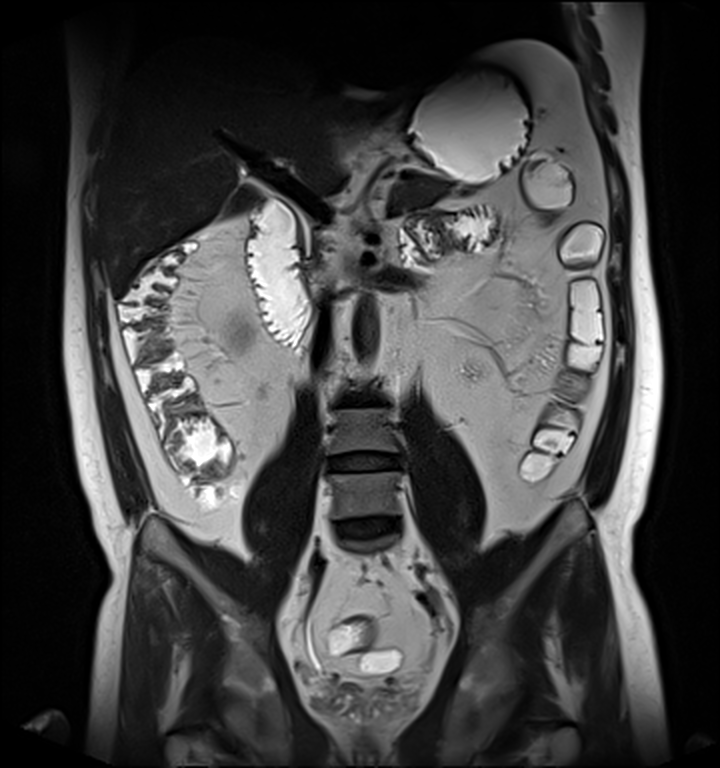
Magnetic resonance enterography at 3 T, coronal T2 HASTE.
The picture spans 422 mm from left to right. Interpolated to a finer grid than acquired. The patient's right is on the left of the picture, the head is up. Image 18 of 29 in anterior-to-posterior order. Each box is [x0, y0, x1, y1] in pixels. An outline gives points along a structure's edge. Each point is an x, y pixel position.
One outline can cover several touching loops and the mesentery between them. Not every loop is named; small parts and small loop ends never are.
This slice shows the stomach to the left of the midline, the duodenum, the small bowel on both sides of the midline, the cecum to the right of the midline, the ascending colon to the right of the midline, the transverse colon to the right of the midline, the descending colon to the left of the midline and the sigmoid colon.
Stomach: box [400, 58, 533, 187].
The duodenum appears in 2 parts: box [244, 198, 313, 351]; outline 406,220 411,220 409,233 417,254 417,263 411,267 402,263 398,251 398,234.
Small bowel, 2 separate parts: outline 238,470 247,474 247,483 241,491 235,497 226,495 215,507 202,511 190,490 197,492 204,486 217,486; box [410, 204, 501, 269].
The cecum is seen at outline 228,436 235,450 231,473 197,491 180,483 162,453 162,448 181,444 190,456 199,458 223,446.
The ascending colon lies at outline 146,268 179,270 179,287 169,300 169,337 187,373 195,378 205,409 227,432 223,445 199,457 190,455 181,443 160,447 120,341 114,304.
Transverse colon: box [148, 238, 197, 269].
The descending colon lies in 2 separate regions: box [518, 156, 575, 217]; outline 578,220 595,220 607,232 601,261 591,272 601,290 607,337 591,391 579,406 583,427 575,445 547,479 528,483 518,475 518,462 530,447 530,432 540,410 554,397 552,390 566,339 566,286 572,274 556,259 556,238.
The sigmoid colon is seen at box [326, 614, 403, 675].